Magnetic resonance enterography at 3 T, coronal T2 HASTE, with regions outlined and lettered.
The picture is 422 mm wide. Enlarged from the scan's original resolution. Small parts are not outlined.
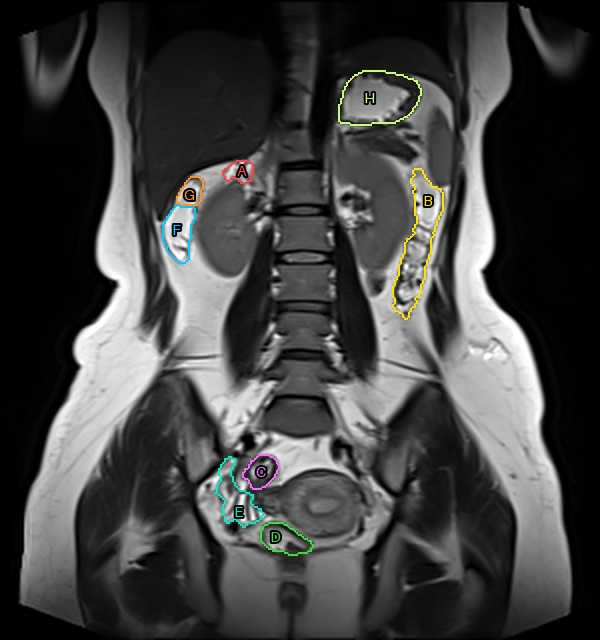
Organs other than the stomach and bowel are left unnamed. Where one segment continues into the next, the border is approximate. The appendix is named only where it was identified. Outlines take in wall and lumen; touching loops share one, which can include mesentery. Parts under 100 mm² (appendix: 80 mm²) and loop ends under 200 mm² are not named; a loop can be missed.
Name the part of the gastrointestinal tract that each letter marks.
A: duodenum
B: descending colon
C: sigmoid colon
D: rectum
E: small intestine
F: ascending colon
G: transverse colon
H: stomach